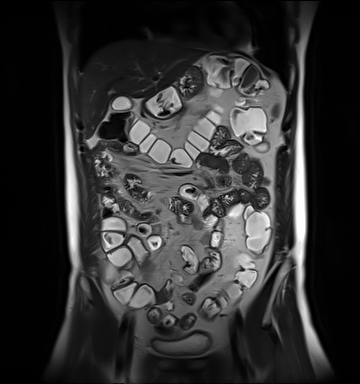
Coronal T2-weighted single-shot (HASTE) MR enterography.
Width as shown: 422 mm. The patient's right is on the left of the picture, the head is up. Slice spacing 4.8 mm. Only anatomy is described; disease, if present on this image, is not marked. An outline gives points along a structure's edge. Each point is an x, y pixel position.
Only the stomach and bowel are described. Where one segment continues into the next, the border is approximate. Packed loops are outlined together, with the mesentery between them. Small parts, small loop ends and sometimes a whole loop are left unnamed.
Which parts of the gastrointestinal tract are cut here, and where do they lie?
The slice passes through the stomach, the small intestine on both sides of the midline, the cecum to the right of the midline, the ascending colon to the right of the midline, the transverse colon on both sides of the midline, the descending colon to the left of the midline and the sigmoid colon to the left of the midline.
The stomach lies at outline (197, 64) (207, 78) (207, 85) (205, 85) (200, 92) (186, 100) (184, 107) (180, 112) (164, 120) (141, 114) (141, 103) (144, 99) (162, 87) (173, 83) (186, 68).
The small intestine lies in 4 separate regions: outline (101, 139) (117, 140) (122, 143) (129, 142) (137, 147) (138, 153) (135, 155) (122, 153) (113, 155) (112, 163) (117, 174) (110, 180) (110, 182) (120, 191) (119, 195) (128, 200) (139, 212) (150, 212) (155, 219) (153, 231) (161, 236) (163, 245) (157, 250) (150, 252) (148, 258) (150, 264) (145, 268) (139, 268) (136, 264) (134, 265) (135, 258) (132, 251) (123, 244) (126, 232) (127, 235) (134, 234) (145, 240) (145, 238) (135, 228) (138, 221) (123, 213) (121, 213) (120, 216) (113, 215) (111, 209) (104, 205) (101, 206) (98, 182) (92, 165) (93, 149); outline (133, 267) (131, 271) (134, 279) (138, 283) (148, 284) (156, 291) (159, 291) (168, 279) (174, 282) (170, 297) (174, 305) (171, 312) (178, 317) (189, 312) (193, 313) (196, 320) (189, 329) (169, 336) (161, 335) (156, 332) (146, 317) (147, 307) (132, 308) (115, 299) (110, 285) (118, 278) (122, 270) (130, 270); outline (126, 174) (136, 175) (141, 180) (141, 186) (151, 192) (149, 199) (141, 201) (129, 194) (124, 188) (124, 177); outline (221, 125) (225, 126) (229, 130) (231, 137) (242, 145) (244, 152) (260, 161) (263, 174) (269, 179) (267, 189) (270, 201) (263, 210) (264, 211) (256, 210) (254, 206) (247, 205) (242, 210) (242, 217) (227, 215) (222, 218) (223, 240) (219, 248) (222, 258) (221, 266) (193, 293) (195, 300) (192, 305) (189, 305) (182, 299) (182, 295) (191, 292) (188, 286) (197, 275) (189, 274) (183, 269) (185, 262) (181, 257) (180, 247) (182, 245) (190, 246) (198, 258) (202, 259) (207, 253) (205, 251) (205, 245) (201, 240) (204, 235) (210, 232) (210, 230) (206, 227) (198, 229) (192, 224) (178, 222) (176, 215) (168, 208) (168, 199) (177, 196) (179, 187) (185, 183) (197, 186) (212, 198) (218, 197) (230, 189) (217, 185) (215, 182) (215, 177) (218, 174) (216, 171) (208, 168) (198, 168) (195, 165) (195, 161) (199, 155) (209, 151) (211, 141) (217, 128), minus the area inside outline (230, 170) (232, 170) (239, 175) (240, 183) (242, 186) (233, 185) (233, 180) (229, 174) and outline (193, 202) (195, 202) (197, 204) (198, 209) (201, 212) (201, 216) (202, 217) (200, 220) (197, 219) (192, 214) (194, 210).
The cecum lies at outline (120, 245) (126, 246) (131, 251) (134, 263) (130, 269) (122, 269) (117, 278) (107, 284) (100, 277) (101, 262) (106, 253).
Ascending colon: outline (103, 206) (111, 210) (113, 216) (118, 216) (124, 219) (127, 224) (125, 238) (122, 244) (114, 247) (107, 252) (104, 252) (101, 248) (99, 234) (101, 223) (100, 209).
The transverse colon lies in 2 separate regions: outline (215, 106) (222, 108) (221, 123) (215, 128) (208, 148) (192, 161) (193, 165) (190, 168) (176, 166) (168, 162) (157, 163) (146, 154) (140, 152) (135, 144) (116, 138) (100, 137) (97, 132) (99, 125) (108, 117) (110, 113) (132, 112) (136, 117) (145, 121) (150, 126) (152, 133) (166, 141) (173, 149) (182, 148) (188, 132) (197, 120); outline (210, 53) (243, 56) (249, 59) (268, 80) (270, 86) (260, 99) (246, 103) (248, 106) (259, 106) (265, 111) (267, 116) (266, 132) (247, 131) (241, 135) (240, 138) (234, 135) (229, 125) (229, 116) (235, 108) (235, 102) (242, 97) (233, 86) (228, 89) (218, 89) (221, 92) (216, 96) (209, 93) (208, 78) (197, 62) (204, 55).
The descending colon appears in 2 parts: outline (247, 132) (266, 133) (266, 139) (270, 145) (269, 151) (257, 152) (253, 148) (243, 143) (241, 137); outline (247, 206) (254, 207) (256, 211) (267, 212) (271, 217) (271, 239) (258, 257) (253, 257) (254, 255) (245, 245) (243, 210).
The sigmoid colon is seen at outline (241, 253) (247, 253) (252, 256) (255, 268) (258, 272) (256, 281) (251, 287) (243, 290) (239, 300) (230, 301) (213, 320) (203, 319) (198, 313) (201, 302) (206, 297) (213, 296) (215, 293) (223, 290) (234, 278) (237, 270) (237, 257).